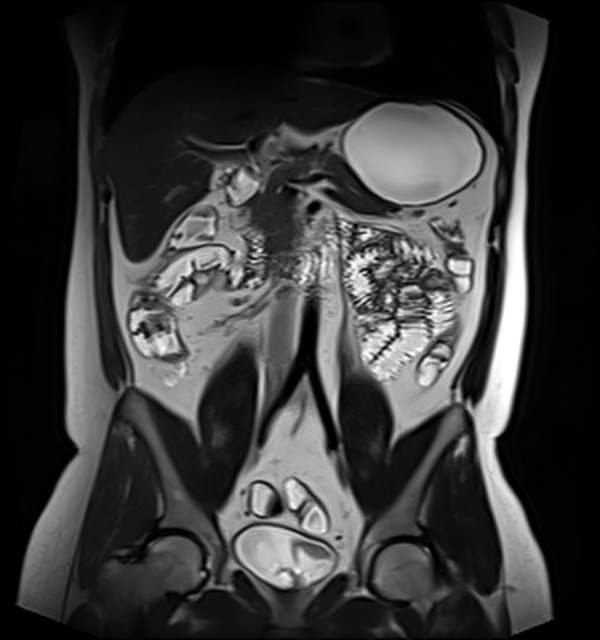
Bowel MRI (enterography), T2-weighted, coronal plane.
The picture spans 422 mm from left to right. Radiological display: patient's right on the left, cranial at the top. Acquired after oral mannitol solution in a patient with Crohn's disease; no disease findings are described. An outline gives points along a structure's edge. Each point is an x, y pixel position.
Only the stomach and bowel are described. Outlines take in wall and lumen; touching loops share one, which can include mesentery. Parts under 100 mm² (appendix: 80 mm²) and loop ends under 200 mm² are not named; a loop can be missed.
The slice passes through the stomach to the left of the midline, the duodenum on both sides of the midline, the small bowel on both sides of the midline, the appendix to the right of the midline, the cecum to the right of the midline, the ascending colon to the right of the midline, the transverse colon to the right of the midline, the descending colon to the left of the midline and the sigmoid colon.
The stomach is seen at outline 380,100 437,102 469,120 485,148 485,163 479,177 459,193 423,207 396,205 368,191 346,163 340,149 340,138 344,128 356,116.
The duodenum lies in 2 separate regions: outline 236,166 251,166 259,170 263,182 261,191 243,207 230,207 224,195 228,172; outline 336,216 347,216 357,222 351,251 319,283 311,287 300,287 271,271 264,275 260,254 256,253 257,259 253,261 248,257 248,244 242,235 246,228 263,232 265,251 270,256 287,260 296,250 311,250 319,246 324,226.
The small bowel appears in 2 parts: outline 242,236 247,244 249,261 257,260 256,254 259,254 263,272 263,283 259,287 226,291 219,285 212,285 195,301 181,307 172,305 156,289 158,274 178,250 195,250 208,244 225,244 245,250 246,246 240,239; outline 358,222 391,222 403,228 410,238 431,246 435,252 433,265 447,276 449,293 457,312 457,327 434,337 425,351 416,355 395,379 389,381 378,381 360,361 354,310 348,305 340,283 340,270 344,258 352,251.
The appendix occupies outline 172,362 174,364 187,362 189,364 189,373 180,377 175,383 168,385 166,383 166,378 170,372 174,371 174,364.
The cecum is seen at outline 130,328 134,332 143,330 148,334 162,330 177,332 189,348 189,357 173,365 155,357 142,357 130,343.
The ascending colon lies at outline 192,234 205,234 209,243 195,249 178,249 171,261 153,276 157,293 165,298 165,305 177,320 177,331 170,331 165,327 155,333 148,333 143,329 134,331 131,327 128,329 128,298 148,277 154,269 152,266 164,253 164,240 168,236 185,238.
The transverse colon lies at outline 202,204 215,206 219,214 217,233 211,241 205,233 192,233 185,237 170,235 174,226 192,208.
Descending colon, 2 separate parts: outline 458,322 463,324 463,335 455,342 455,353 451,361 441,370 441,375 433,385 418,385 416,364 426,353 428,346 448,330 457,328; outline 432,218 441,218 446,222 457,220 463,230 465,251 475,264 473,287 465,295 456,293 450,287 448,272 444,267 446,246 428,225.
The sigmoid colon is seen at outline 290,476 307,484 323,502 331,520 327,533 319,537 306,535 298,525 298,518 287,509 277,517 256,517 248,513 246,490 250,482 265,480 283,496 282,484.